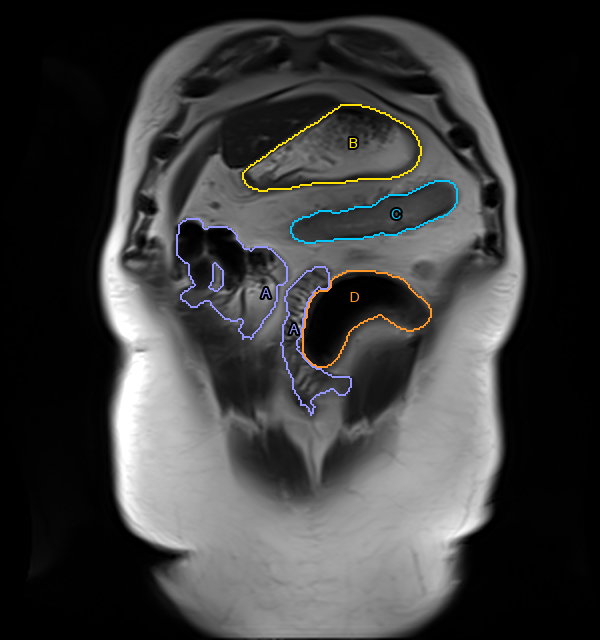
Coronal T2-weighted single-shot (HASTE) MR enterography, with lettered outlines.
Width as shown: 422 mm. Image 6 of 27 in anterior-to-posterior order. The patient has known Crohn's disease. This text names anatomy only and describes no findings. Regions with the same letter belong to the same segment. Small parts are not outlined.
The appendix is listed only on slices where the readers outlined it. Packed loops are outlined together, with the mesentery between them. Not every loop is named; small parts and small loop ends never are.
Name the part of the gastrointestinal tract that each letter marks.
A: small bowel
B: stomach
C: transverse colon
D: sigmoid colon